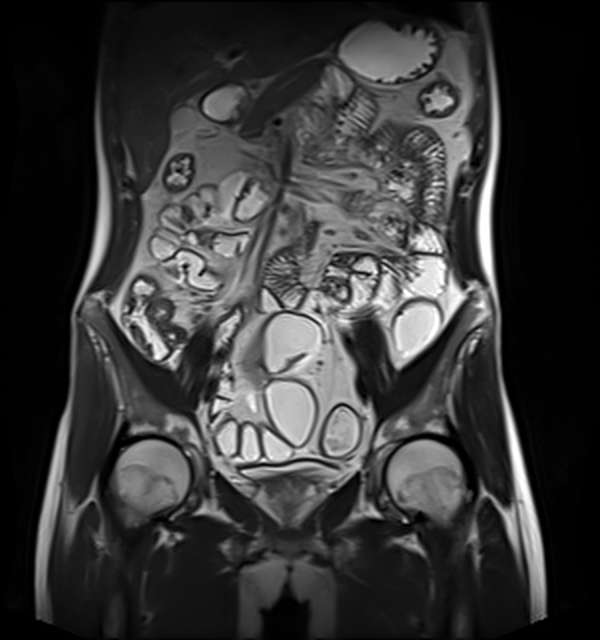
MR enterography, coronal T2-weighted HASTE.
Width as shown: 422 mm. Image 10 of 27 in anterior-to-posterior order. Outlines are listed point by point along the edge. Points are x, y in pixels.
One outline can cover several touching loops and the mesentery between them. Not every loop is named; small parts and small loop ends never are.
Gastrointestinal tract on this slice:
- Stomach: outline 218,84 239,84 249,88 251,92 249,107 241,112 235,123 210,121 198,109 198,100 202,94; outline 372,18 388,22 423,22 433,26 443,42 435,67 419,79 397,85 372,83 350,73 336,59 336,46 348,30
- Small intestine: outline 234,172 247,172 257,178 269,192 269,205 247,224 255,238 249,255 243,263 226,267 223,287 215,295 206,295 174,281 160,262 148,253 148,238 158,227 158,212 166,204 179,202 202,184 217,184; outline 156,296 171,300 171,321 181,326 189,338 181,354 181,363 175,371 168,369 161,361 154,361 163,360 168,355 166,334 154,315 154,306 150,305; outline 240,302 247,304 249,311 243,327 233,338 227,356 233,370 235,392 229,413 238,422 269,426 273,435 291,448 291,459 287,461 272,461 267,457 242,461 239,455 226,457 216,451 212,434 206,425 210,403 206,374 208,366 216,359 214,330 218,320; outline 330,64 345,68 358,84 377,94 379,113 374,126 379,126 384,120 395,120 410,126 421,124 433,128 441,138 447,156 447,285 437,297 410,295 388,305 381,313 373,309 360,309 351,316 349,323 320,323 313,317 295,311 262,315 256,311 256,290 262,262 276,250 296,242 303,242 309,248 310,238 304,230 310,222 319,222 319,229 311,242 311,249 307,250 307,255 301,262 299,274 299,279 308,288 315,288 320,283 326,264 336,252 379,254 382,250 396,249 384,235 384,220 388,216 403,214 406,208 392,199 384,187 390,168 378,163 375,157 366,155 355,139 348,139 336,131 334,116 340,102 334,101 322,91 322,80
- Cecum: outline 146,304 149,304 147,315 157,320 165,334 167,355 163,359 152,359 132,339 130,332 120,321 126,321 126,314 130,310 139,312
- Ascending colon: outline 136,274 149,274 155,278 159,293 143,309 130,309 125,314 125,321 122,321 120,304; outline 180,150 193,152 197,169 187,191 170,193 162,187 164,162
- Transverse colon: outline 438,78 445,78 459,88 461,103 447,117 426,117 418,107 416,96 428,82
- Descending colon: outline 410,296 435,300 447,312 449,321 417,351 402,355 396,349 390,331 390,318 396,313 398,304
- Sigmoid colon: outline 280,312 295,312 313,318 323,326 319,351 305,365 285,374 307,384 319,406 309,441 297,449 274,435 266,417 262,390 242,371 246,350 256,341 264,320; outline 336,404 349,404 363,418 361,443 347,459 328,459 318,453 318,432 326,414